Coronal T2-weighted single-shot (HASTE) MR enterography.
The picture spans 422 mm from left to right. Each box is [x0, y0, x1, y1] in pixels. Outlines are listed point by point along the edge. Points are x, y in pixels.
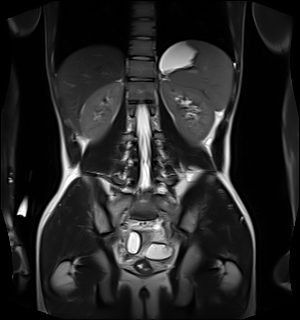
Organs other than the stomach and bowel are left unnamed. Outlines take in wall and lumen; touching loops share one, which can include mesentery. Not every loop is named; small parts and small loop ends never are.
Seen on this image: the stomach on the left side, the descending colon on the left side, the sigmoid colon and the rectum.
The stomach occupies box [157, 41, 197, 75].
The descending colon lies at box [186, 167, 196, 180].
The sigmoid colon lies in 2 separate regions: box [126, 230, 149, 254]; box [143, 242, 173, 260].
The rectum occupies box [133, 259, 152, 276].